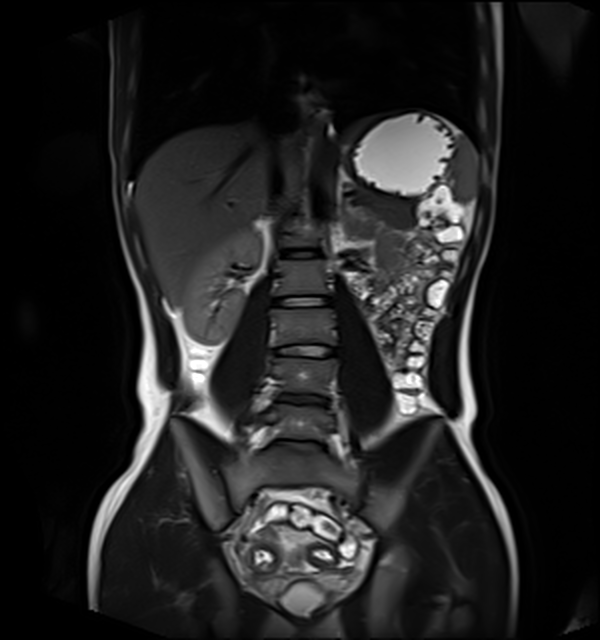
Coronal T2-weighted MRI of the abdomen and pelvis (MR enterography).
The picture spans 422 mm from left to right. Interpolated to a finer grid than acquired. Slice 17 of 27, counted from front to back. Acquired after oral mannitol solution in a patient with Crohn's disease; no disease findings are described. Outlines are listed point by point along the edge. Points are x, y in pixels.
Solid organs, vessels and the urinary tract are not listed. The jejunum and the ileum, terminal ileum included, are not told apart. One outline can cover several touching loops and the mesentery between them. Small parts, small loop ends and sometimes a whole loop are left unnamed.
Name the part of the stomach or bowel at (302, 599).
Rectum.
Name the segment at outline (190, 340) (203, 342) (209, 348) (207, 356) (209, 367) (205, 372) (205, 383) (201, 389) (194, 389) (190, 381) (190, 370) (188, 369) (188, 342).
Ascending colon.
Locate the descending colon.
Outline (442, 182) (451, 188) (453, 197) (465, 208) (465, 237) (457, 246) (459, 261) (427, 342) (423, 368) (425, 397) (415, 413) (404, 415) (396, 407) (390, 378) (408, 355) (412, 328) (422, 309) (422, 288) (436, 273) (440, 251) (437, 243) (420, 233) (414, 210) (416, 204).
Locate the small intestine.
Outline (262, 544) (269, 544) (279, 552) (279, 567) (273, 573) (256, 575) (250, 569) (250, 554); outline (312, 542) (333, 546) (339, 552) (331, 571) (320, 571) (308, 559) (306, 548); outline (384, 232) (399, 234) (404, 246) (417, 236) (437, 252) (435, 273) (419, 290) (421, 309) (411, 328) (407, 355) (399, 365) (388, 363) (378, 345) (376, 328) (366, 319) (362, 304) (352, 291) (352, 282) (360, 274) (368, 270) (380, 271) (376, 265) (376, 244).
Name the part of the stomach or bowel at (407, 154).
Stomach.
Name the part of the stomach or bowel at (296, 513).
Sigmoid colon.
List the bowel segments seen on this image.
Seen on this image: the stomach to the left of the midline, the small intestine on both sides of the midline, the ascending colon to the right of the midline, the descending colon to the left of the midline, the sigmoid colon on both sides of the midline and the rectum.